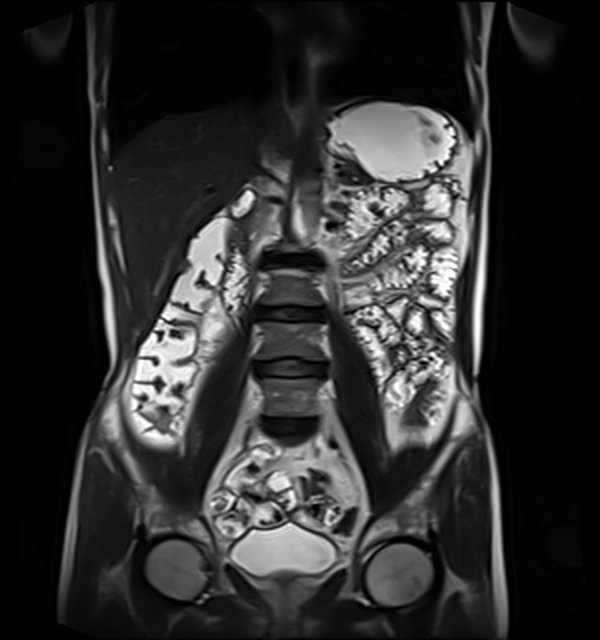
Magnetic resonance enterography at 3 T, coronal T2 HASTE.
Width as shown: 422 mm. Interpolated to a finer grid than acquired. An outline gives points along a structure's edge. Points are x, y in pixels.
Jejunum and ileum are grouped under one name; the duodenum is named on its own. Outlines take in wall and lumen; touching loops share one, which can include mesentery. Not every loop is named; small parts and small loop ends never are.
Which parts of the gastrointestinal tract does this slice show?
Seen on this image: the stomach on the left side, the duodenum on the right side, the jejunum/ileum on both sides, the cecum on the right side, the ascending colon on the right side, the transverse colon on the right side, the descending colon on the left side and the sigmoid colon.
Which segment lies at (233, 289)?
Duodenum.
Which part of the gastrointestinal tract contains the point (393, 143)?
Stomach.
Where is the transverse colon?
Outline (210, 290) (215, 290) (215, 297) (221, 306) (225, 333) (213, 359) (206, 361) (200, 355) (200, 346) (202, 320) (208, 307).
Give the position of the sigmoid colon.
Outline (308, 468) (323, 470) (331, 476) (327, 497) (312, 497) (307, 501) (302, 499) (298, 476) (303, 476); outline (350, 506) (357, 508) (357, 517) (351, 533) (347, 537) (334, 535) (330, 531) (330, 526) (337, 522) (342, 517) (344, 510).